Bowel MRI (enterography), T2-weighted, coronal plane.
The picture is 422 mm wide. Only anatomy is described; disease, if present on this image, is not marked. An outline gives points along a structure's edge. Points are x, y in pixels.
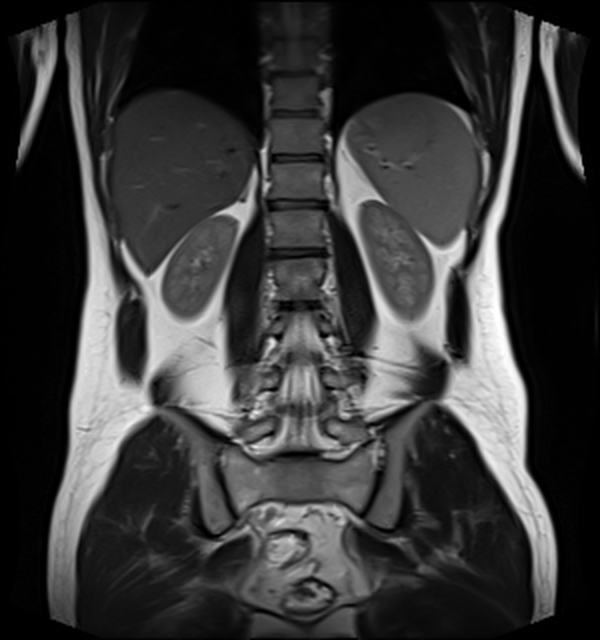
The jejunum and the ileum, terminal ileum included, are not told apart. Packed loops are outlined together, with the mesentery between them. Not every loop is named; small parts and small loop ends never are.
The sigmoid colon lies at outline (284, 528) (297, 528) (309, 534) (309, 553) (301, 561) (315, 560) (319, 565) (305, 577) (288, 579) (283, 569) (268, 567) (262, 555) (262, 544) (268, 534).
Rectum: outline (308, 576) (315, 576) (333, 586) (337, 592) (335, 601) (315, 615) (286, 613) (280, 607) (282, 598) (294, 589) (298, 580).